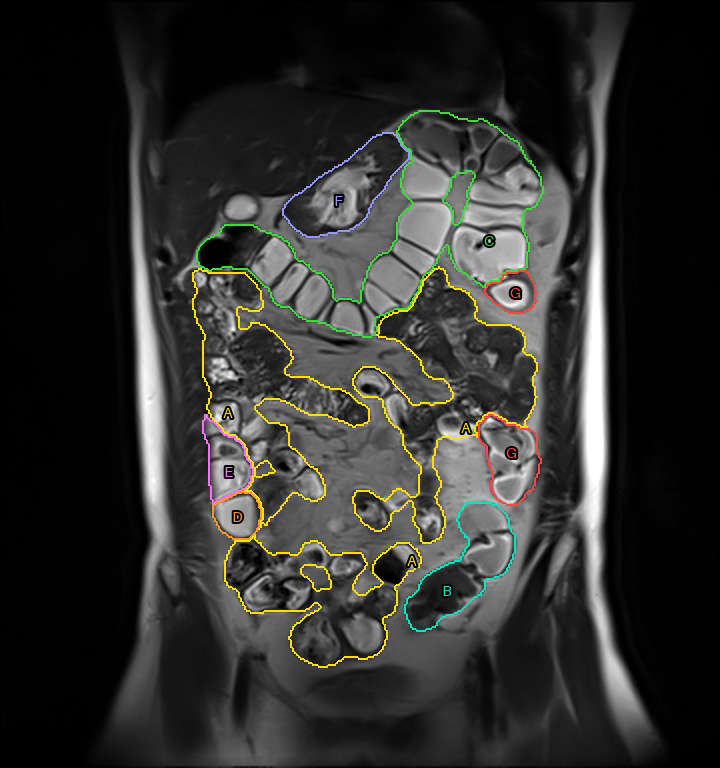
Bowel MRI (enterography), T2-weighted, coronal plane, with regions outlined and lettered.
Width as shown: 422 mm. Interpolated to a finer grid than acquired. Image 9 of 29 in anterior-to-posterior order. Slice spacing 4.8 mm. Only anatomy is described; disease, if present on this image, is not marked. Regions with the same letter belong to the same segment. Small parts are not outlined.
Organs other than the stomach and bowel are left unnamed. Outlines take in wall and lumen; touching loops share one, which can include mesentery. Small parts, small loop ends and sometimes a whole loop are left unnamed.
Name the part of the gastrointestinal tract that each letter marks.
A: small intestine
B: sigmoid colon
C: transverse colon
D: cecum
E: ascending colon
F: stomach
G: descending colon